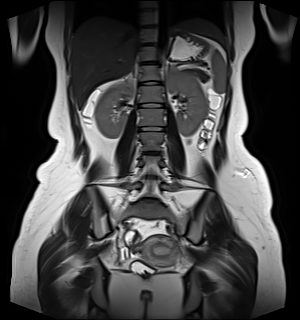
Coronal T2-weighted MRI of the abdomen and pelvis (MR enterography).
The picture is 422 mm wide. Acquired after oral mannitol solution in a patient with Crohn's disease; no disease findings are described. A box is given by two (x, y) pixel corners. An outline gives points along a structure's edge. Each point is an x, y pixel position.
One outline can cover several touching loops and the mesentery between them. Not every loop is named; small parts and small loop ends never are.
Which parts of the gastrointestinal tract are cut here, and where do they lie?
Stomach: box (167, 32)-(209, 61).
The small intestine occupies box (119, 247)-(128, 262).
The ascending colon occupies box (81, 100)-(94, 127).
The transverse colon occupies outline (102, 88) (102, 90) (97, 96) (97, 101) (96, 102) (95, 102) (92, 99) (89, 99) (88, 98) (89, 97) (89, 95) (92, 92) (93, 92) (98, 89) (101, 89).
The descending colon lies in 2 separate regions: outline (210, 112) (212, 112) (215, 116) (215, 124) (212, 129) (212, 136) (210, 140) (208, 141) (208, 143) (203, 150) (203, 153) (200, 154) (199, 149) (197, 147) (197, 135) (203, 126) (204, 120) (207, 118); box (207, 88)-(222, 110).
Sigmoid colon: box (122, 229)-(141, 247).
The rectum occupies box (129, 260)-(156, 275).